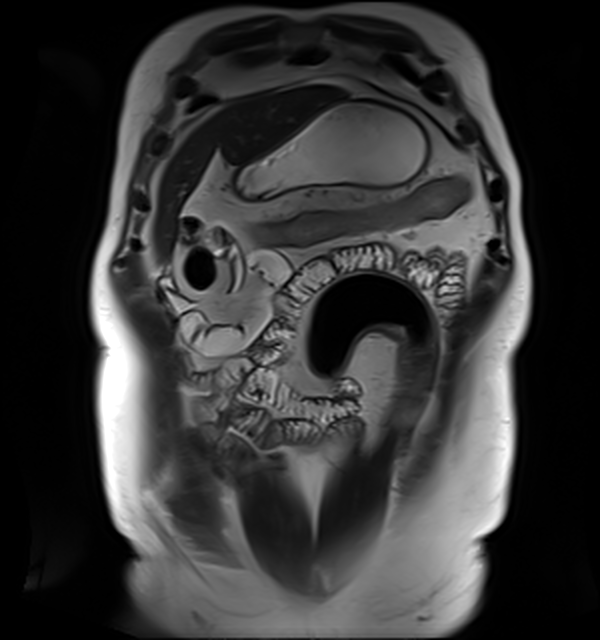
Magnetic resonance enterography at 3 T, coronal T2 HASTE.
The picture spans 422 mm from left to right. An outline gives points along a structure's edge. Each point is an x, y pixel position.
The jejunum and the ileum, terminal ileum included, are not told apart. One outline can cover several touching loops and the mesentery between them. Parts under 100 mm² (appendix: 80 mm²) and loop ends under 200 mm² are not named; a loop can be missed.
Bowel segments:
- Stomach: outline (360, 98) (381, 100) (403, 108) (423, 124) (431, 142) (431, 157) (415, 179) (393, 189) (310, 185) (286, 191) (267, 201) (244, 201) (234, 193) (232, 176) (238, 168) (271, 152) (324, 108) (336, 102)
- Small intestine: outline (212, 228) (227, 228) (233, 234) (242, 260) (254, 248) (275, 248) (294, 266) (301, 266) (332, 248) (366, 242) (387, 242) (400, 254) (406, 250) (425, 254) (434, 246) (446, 252) (459, 250) (467, 256) (465, 301) (448, 331) (438, 321) (434, 292) (418, 289) (395, 269) (354, 269) (334, 277) (301, 308) (295, 324) (295, 337) (287, 342) (285, 357) (275, 369) (281, 381) (302, 396) (331, 396) (334, 389) (332, 378) (355, 378) (363, 388) (359, 398) (359, 417) (365, 429) (357, 437) (345, 433) (328, 435) (317, 445) (282, 443) (273, 449) (260, 449) (250, 441) (249, 447) (260, 458) (266, 454) (285, 454) (287, 465) (269, 475) (236, 479) (222, 467) (204, 434) (198, 431) (198, 424) (204, 421) (198, 411) (202, 396) (180, 377) (172, 348) (179, 346) (189, 352) (196, 372) (213, 370) (224, 360) (204, 357) (180, 339) (174, 318) (156, 287) (156, 280) (162, 274) (171, 274) (179, 289) (195, 302) (195, 307) (205, 314) (210, 324) (239, 324) (254, 314) (271, 316) (274, 313) (272, 298) (276, 288) (263, 279) (250, 277) (245, 265) (239, 291) (235, 295) (226, 293) (234, 277) (234, 268) (227, 255) (213, 258) (215, 281) (209, 289) (194, 291) (186, 283) (182, 275) (186, 254), minus the area inside outline (268, 406) (270, 408) (275, 408) (281, 414) (281, 417) (272, 417)
- Transverse colon: outline (444, 176) (465, 176) (473, 184) (469, 201) (445, 219) (428, 219) (401, 229) (378, 229) (332, 237) (313, 247) (270, 247) (258, 243) (254, 237) (256, 226) (262, 222) (285, 220) (300, 210) (359, 210) (381, 206) (403, 200) (428, 180)
- Sigmoid colon: outline (348, 274) (399, 276) (425, 298) (439, 326) (437, 379) (421, 417) (413, 424) (407, 453) (397, 459) (384, 459) (380, 455) (378, 432) (392, 403) (398, 344) (379, 333) (364, 335) (353, 348) (349, 365) (335, 377) (318, 377) (306, 365) (306, 324) (312, 306) (332, 282)